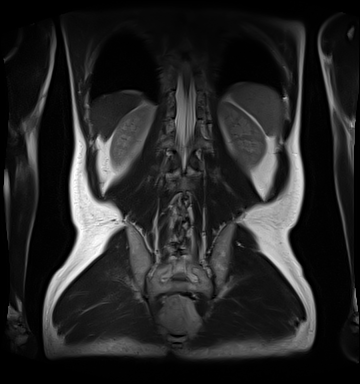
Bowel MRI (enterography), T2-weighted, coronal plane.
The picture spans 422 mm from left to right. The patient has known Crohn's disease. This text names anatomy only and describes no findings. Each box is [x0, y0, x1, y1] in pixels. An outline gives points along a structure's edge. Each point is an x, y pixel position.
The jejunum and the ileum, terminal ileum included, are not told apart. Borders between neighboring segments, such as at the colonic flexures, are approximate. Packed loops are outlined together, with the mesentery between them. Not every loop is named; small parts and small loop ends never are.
No stomach, small bowel, colon or rectum is identified on this slice.